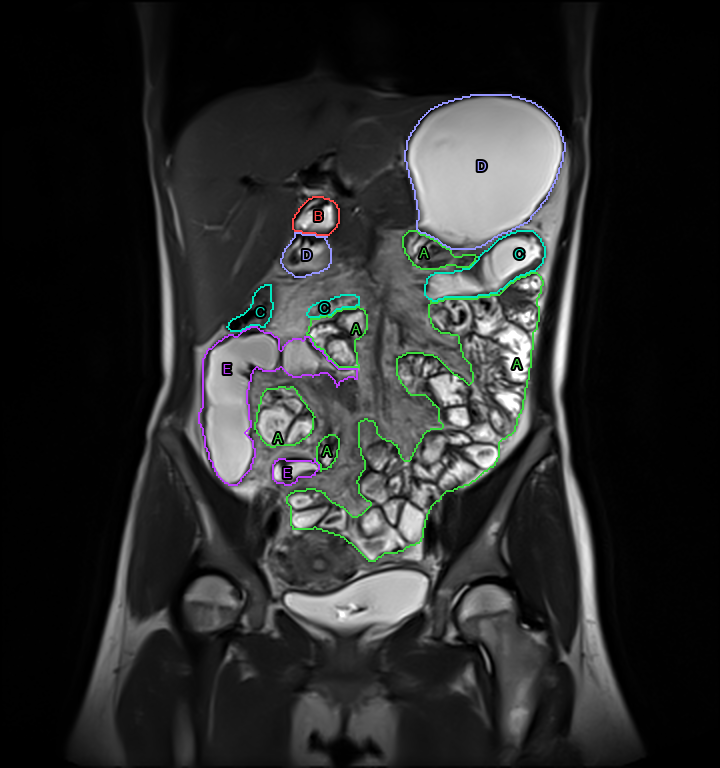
MR enterography, coronal T2-weighted HASTE, with lettered outlines.
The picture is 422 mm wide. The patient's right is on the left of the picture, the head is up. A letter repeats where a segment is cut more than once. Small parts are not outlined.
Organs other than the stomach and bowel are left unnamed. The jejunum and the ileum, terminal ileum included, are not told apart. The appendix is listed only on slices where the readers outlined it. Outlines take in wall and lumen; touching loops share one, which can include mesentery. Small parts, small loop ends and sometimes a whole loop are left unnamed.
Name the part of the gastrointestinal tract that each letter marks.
A: small intestine (jejunum and ileum)
B: duodenum
C: transverse colon
D: stomach
E: sigmoid colon